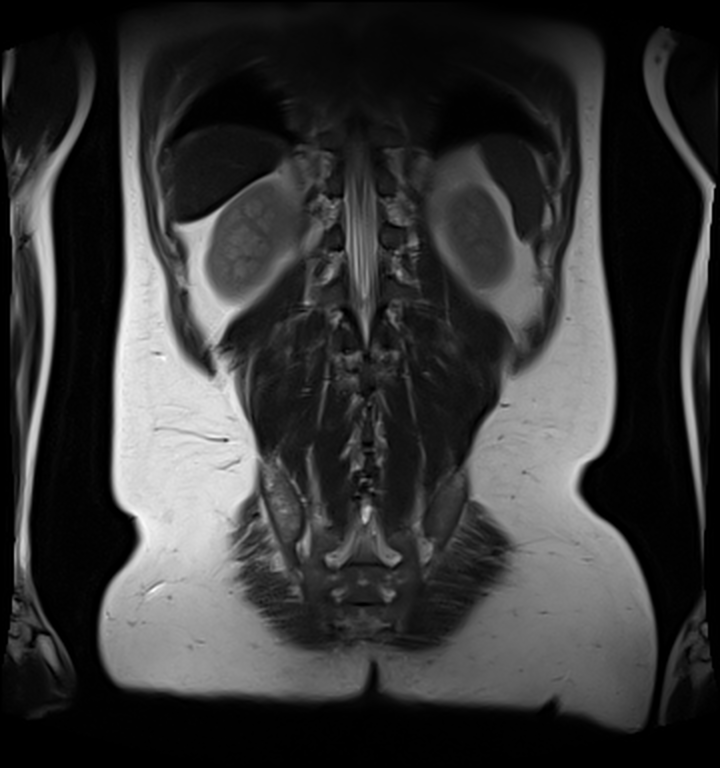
Magnetic resonance enterography at 3 T, coronal T2 HASTE.
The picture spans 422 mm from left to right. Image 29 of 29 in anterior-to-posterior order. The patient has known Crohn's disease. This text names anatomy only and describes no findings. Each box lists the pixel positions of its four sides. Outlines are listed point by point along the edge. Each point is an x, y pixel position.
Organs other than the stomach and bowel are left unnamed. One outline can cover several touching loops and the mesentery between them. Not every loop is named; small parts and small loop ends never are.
This image shows no part of the stomach, small intestine, colon or rectum.